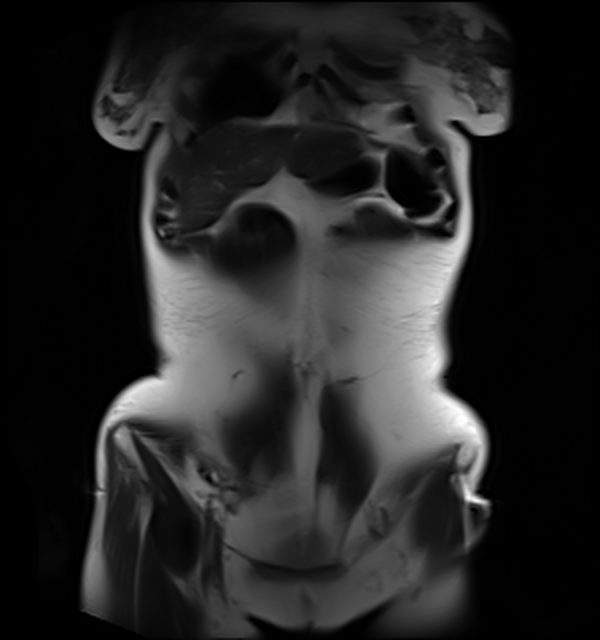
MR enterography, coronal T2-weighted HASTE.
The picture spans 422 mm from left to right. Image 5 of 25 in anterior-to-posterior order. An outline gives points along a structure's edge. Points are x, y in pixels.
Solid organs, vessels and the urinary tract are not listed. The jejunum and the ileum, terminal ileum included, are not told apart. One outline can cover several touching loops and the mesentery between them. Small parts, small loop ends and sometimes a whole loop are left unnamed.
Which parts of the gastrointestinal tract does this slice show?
Seen on this image: the stomach, the small intestine to the right of the midline and the transverse colon on both sides of the midline.
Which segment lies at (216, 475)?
Small intestine.
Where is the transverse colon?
Outline 250,202 269,202 287,216 295,228 293,239 283,247 242,245 234,241 232,228 236,210; outline 394,150 409,152 431,174 441,196 439,207 427,217 418,217 419,227 405,241 361,247 336,243 330,237 330,228 336,222 351,218 354,210 364,202 383,204 398,218 406,213 388,195 384,185 386,160.
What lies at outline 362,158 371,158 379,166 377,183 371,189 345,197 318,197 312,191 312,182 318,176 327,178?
Stomach.